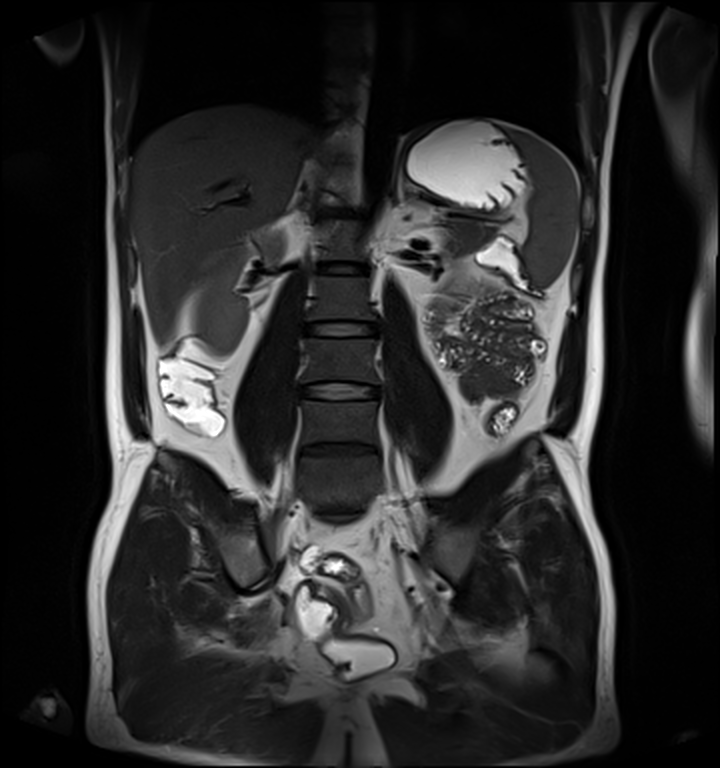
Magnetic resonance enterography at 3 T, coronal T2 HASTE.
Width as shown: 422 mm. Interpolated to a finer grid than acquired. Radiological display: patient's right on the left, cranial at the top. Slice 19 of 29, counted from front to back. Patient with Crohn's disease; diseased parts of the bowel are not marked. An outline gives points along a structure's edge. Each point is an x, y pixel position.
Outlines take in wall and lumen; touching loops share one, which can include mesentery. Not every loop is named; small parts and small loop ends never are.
This slice shows the stomach on the left side, the small intestine on both sides, the ascending colon on the right side, the descending colon on the left side, the sigmoid colon and the rectum.
The stomach is seen at outline 460,116 495,122 523,154 527,189 509,207 489,213 458,207 420,189 404,175 402,160 408,144 432,126.
The small intestine appears in 2 parts: outline 298,562 311,574 310,578 339,594 337,607 347,620 343,631 332,631 315,641 300,633 292,607 294,572; outline 480,284 505,288 533,306 537,329 547,342 547,355 537,364 531,385 517,397 486,399 481,405 470,405 458,391 458,374 436,361 424,314 432,304 449,308 467,302.
The ascending colon is seen at outline 188,334 197,336 205,349 223,362 215,380 215,395 227,418 227,427 215,439 194,435 170,419 158,395 156,362.
The descending colon appears in 2 parts: outline 500,232 517,242 523,273 534,288 543,290 543,299 534,299 518,291 503,277 490,273 474,261 474,254; outline 504,400 517,402 519,417 503,435 492,437 484,431 484,416.
The sigmoid colon lies at outline 310,544 315,544 322,552 341,552 349,556 359,564 369,585 363,579 350,579 342,585 331,577 306,571 300,554.
The rectum appears in 2 parts: outline 332,632 385,638 397,648 397,663 383,673 344,683 316,651 316,644; outline 350,580 363,580 371,588 373,611 363,621 348,627 348,620 338,607 338,598 344,595 344,582.